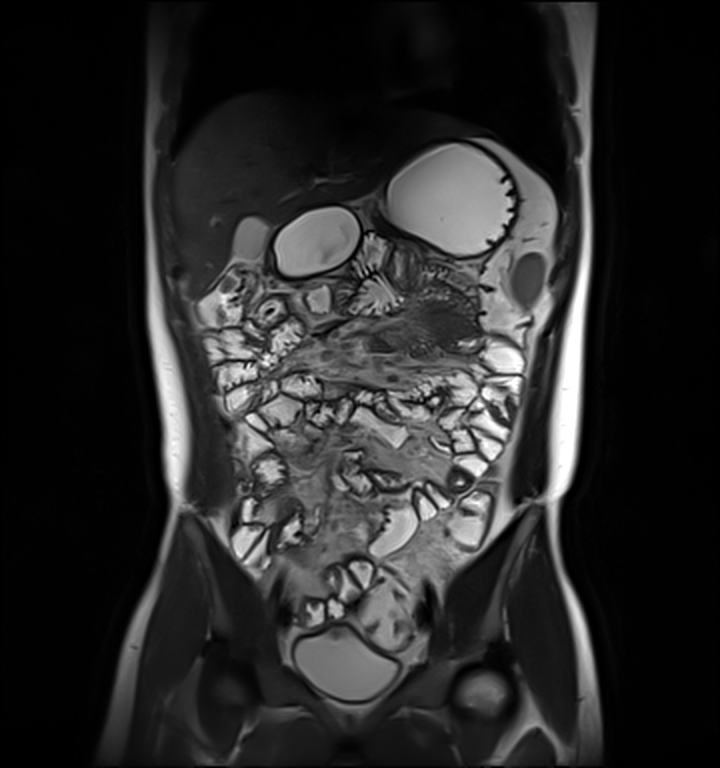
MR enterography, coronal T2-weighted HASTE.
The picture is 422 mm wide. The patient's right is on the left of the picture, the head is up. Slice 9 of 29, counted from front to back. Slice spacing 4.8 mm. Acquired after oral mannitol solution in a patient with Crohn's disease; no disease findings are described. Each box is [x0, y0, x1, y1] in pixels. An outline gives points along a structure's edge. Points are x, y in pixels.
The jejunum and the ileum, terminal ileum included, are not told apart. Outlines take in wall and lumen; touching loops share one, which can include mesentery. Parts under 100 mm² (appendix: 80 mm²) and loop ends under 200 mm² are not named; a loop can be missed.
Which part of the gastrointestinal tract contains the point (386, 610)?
Sigmoid colon.
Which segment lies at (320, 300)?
Transverse colon.
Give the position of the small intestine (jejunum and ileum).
Outline 368,230 379,230 398,244 447,264 456,274 465,274 475,282 477,327 488,338 507,342 523,352 523,389 511,437 491,469 460,493 447,509 422,521 401,549 377,562 375,583 351,598 341,621 308,629 298,625 294,616 306,596 328,595 322,581 324,568 346,554 366,553 366,544 358,543 352,533 356,520 368,521 366,508 330,483 342,452 363,448 363,463 368,468 393,470 408,480 443,484 452,458 434,449 428,438 443,436 444,432 436,423 435,413 425,421 404,419 409,439 394,449 351,425 332,425 325,430 321,443 284,451 289,466 285,486 289,495 308,512 321,506 325,515 305,545 276,553 269,569 254,579 228,543 240,523 238,510 250,487 248,460 238,451 238,422 224,411 216,393 202,336 237,328 264,294 281,292 289,296 291,309 307,326 301,345 283,360 283,369 315,374 323,382 326,398 335,398 350,386 405,390 430,376 467,368 470,360 463,355 434,351 412,357 404,347 403,311 381,317 348,317 340,311 332,278 340,273; box [368, 336, 391, 353].
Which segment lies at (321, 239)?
Stomach.
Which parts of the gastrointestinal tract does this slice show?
This slice shows the stomach on both sides of the midline, the small intestine (jejunum and ileum) on both sides of the midline, the cecum on the patient's right, the transverse colon on both sides of the midline, the descending colon on the patient's left and the sigmoid colon.